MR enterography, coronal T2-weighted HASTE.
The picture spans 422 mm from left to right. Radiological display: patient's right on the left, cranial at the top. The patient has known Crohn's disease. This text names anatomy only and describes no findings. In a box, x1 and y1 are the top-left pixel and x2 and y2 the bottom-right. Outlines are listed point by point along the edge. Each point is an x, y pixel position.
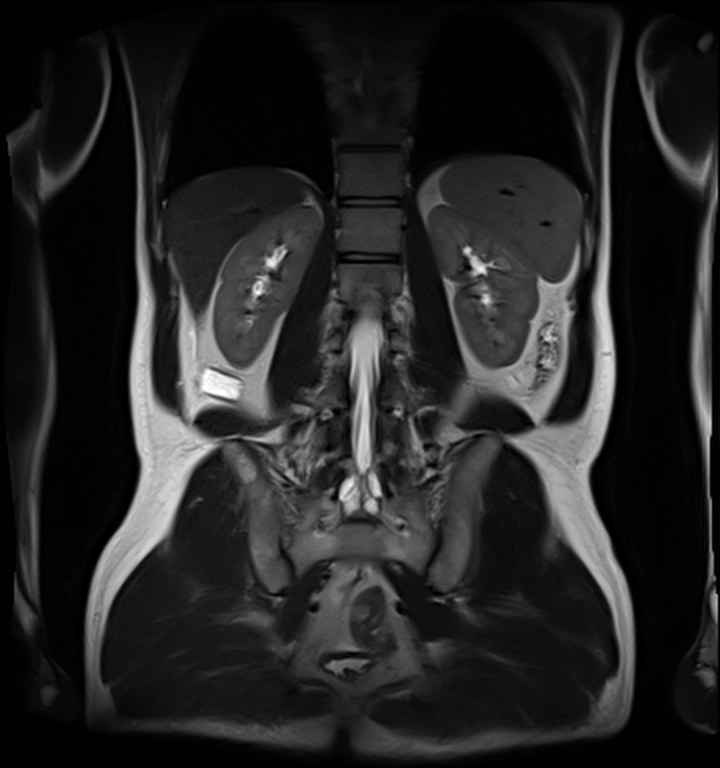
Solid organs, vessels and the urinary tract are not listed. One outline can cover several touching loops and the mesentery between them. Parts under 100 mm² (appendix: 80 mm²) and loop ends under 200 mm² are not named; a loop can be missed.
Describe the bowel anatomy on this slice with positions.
This slice shows the ascending colon to the right of the midline, the descending colon to the left of the midline and the rectum.
The ascending colon is seen at box x1=196 y1=366 x2=243 y2=403.
The descending colon lies at box x1=530 y1=312 x2=559 y2=391.
The rectum is seen at outline 370,586 379,586 385,594 379,635 391,636 395,649 380,657 357,681 340,681 318,667 318,658 326,652 366,651 352,635 350,618 356,596.